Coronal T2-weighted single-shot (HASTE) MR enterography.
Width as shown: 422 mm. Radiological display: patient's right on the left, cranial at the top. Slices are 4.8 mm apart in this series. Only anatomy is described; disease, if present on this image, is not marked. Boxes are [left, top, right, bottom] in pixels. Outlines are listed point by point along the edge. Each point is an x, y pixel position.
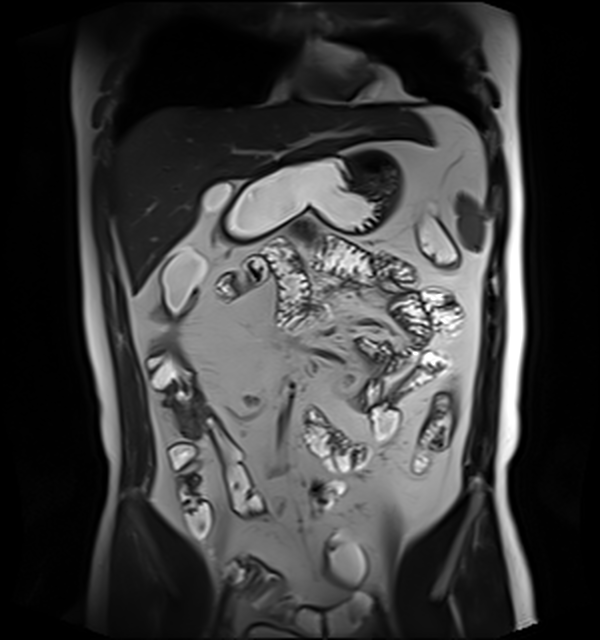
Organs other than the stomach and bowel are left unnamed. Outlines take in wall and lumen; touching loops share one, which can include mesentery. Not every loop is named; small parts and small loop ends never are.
This slice shows the stomach on both sides of the midline, the small intestine on both sides of the midline, the cecum on the patient's right, the ascending colon on the patient's right, the descending colon on the patient's left and the sigmoid colon.
The stomach is seen at box [218, 148, 401, 245].
The small intestine appears in 5 parts: outline 184,438 195,440 199,448 197,457 203,464 199,472 203,478 199,493 211,502 215,512 211,533 203,541 196,541 182,521 176,497 176,478 170,477 172,470 166,457 166,448; outline 204,396 225,429 245,452 243,461 251,474 255,491 265,498 267,504 265,515 242,519 230,509 222,466 212,442 206,437 206,426 198,413 198,408 204,405; outline 322,234 337,234 370,252 387,252 409,262 417,272 415,287 418,290 428,286 445,288 455,294 465,312 463,327 457,337 448,339 434,335 429,342 432,350 443,350 447,354 451,360 449,369 397,402 401,410 401,425 385,443 374,439 368,418 354,409 350,400 366,380 376,375 374,366 356,351 354,338 367,336 378,342 387,340 396,350 408,343 408,336 388,311 391,293 365,285 330,291 323,296 323,301 331,308 331,317 312,319 299,335 288,335 276,327 274,321 276,282 271,275 233,301 220,299 214,291 220,274 228,270 241,272 244,258 259,252 276,236 287,238 309,262 312,248, not counting the area inside outline 306,266 309,266 315,272 315,275 317,276 317,287 312,283 and outline 408,366 409,369 399,379 396,379 393,383 390,383 389,385 386,383 384,376 391,376 392,374 397,374 398,372 405,370; outline 248,554 259,558 285,576 287,591 296,604 329,608 349,598 352,592 363,590 371,596 369,613 361,627 351,635 306,635 281,617 256,609 252,600 241,589 224,581 220,573 222,566 236,556; outline 308,406 321,408 327,419 352,442 365,444 371,450 367,467 357,473 344,475 347,491 331,509 315,519 310,517 308,488 314,480 325,482 332,474 324,469 322,462 304,445 302,414.
The cecum occupies outline 190,416 197,416 205,426 205,435 201,441 182,437 178,433 180,422.
The ascending colon lies at outline 180,248 195,248 203,254 209,262 209,273 199,288 195,305 179,326 181,347 189,356 189,363 197,374 197,387 203,394 203,405 197,408 201,419 190,415 176,427 170,408 160,405 164,394 158,393 148,381 144,360 152,340 170,329 169,323 156,323 148,314 162,301 158,272 170,254.
The descending colon lies in 2 separate regions: outline 428,198 439,200 441,221 461,250 463,259 453,275 444,275 434,267 414,241 414,222; box [416, 370, 459, 449].
The sigmoid colon lies in 2 separate regions: box [322, 530, 369, 589]; outline 416,446 426,450 443,450 429,456 431,461 423,473 414,473 410,469.